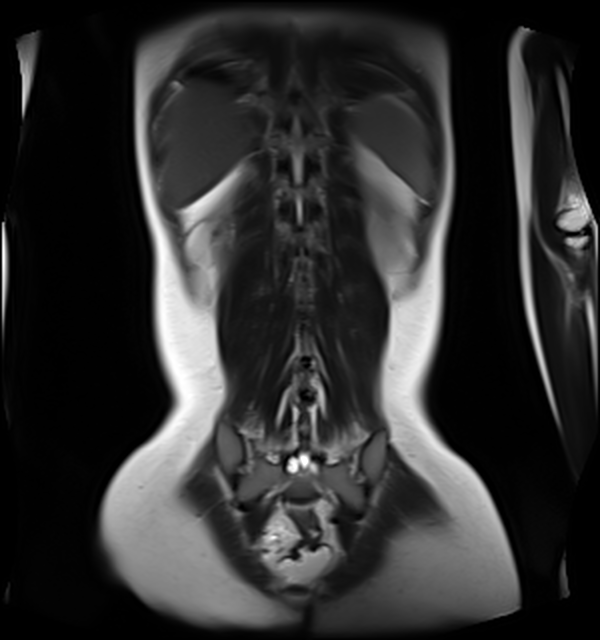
Coronal T2-weighted MRI of the abdomen and pelvis (MR enterography).
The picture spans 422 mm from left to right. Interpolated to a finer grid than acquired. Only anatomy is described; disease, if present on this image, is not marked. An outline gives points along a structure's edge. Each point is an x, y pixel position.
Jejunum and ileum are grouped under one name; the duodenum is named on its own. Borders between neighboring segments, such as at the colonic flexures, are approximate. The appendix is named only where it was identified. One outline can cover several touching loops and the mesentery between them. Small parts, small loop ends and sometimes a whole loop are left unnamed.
Seen on this image: the rectum.
Stomach and bowel:
- Rectum: outline 286,510 311,510 323,528 321,541 333,548 333,559 311,585 286,583 276,573 276,562 302,539